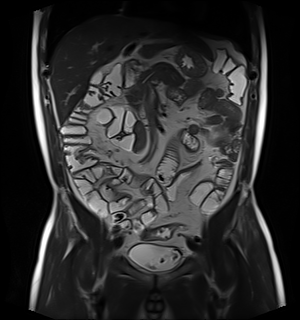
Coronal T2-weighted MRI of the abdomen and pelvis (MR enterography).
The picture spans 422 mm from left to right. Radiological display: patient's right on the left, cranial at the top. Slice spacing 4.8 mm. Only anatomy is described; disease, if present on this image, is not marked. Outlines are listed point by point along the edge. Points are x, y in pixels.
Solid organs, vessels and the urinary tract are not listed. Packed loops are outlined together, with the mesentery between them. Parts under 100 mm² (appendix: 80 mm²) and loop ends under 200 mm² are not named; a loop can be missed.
Seen on this image: the stomach on the left side, the duodenum, the small bowel on both sides, the cecum on the right side, the ascending colon on the right side, the transverse colon on the left side, the descending colon on the left side and the sigmoid colon.
The stomach occupies outline 183,47 190,47 204,59 207,70 202,76 192,77 186,74 175,61 174,56 177,55 179,49.
The duodenum occupies outline 133,58 137,59 140,63 144,63 148,66 145,69 142,69 137,76 135,77 135,82 133,85 128,88 125,88 123,78 123,63.
Small bowel, 5 separate parts: outline 172,139 174,139 178,145 179,165 177,168 178,171 174,175 170,183 167,186 163,186 161,188 165,198 168,201 168,210 159,212 151,224 146,226 141,230 135,232 131,230 123,229 117,224 112,222 109,215 102,217 95,213 88,206 86,201 79,193 73,182 73,175 81,170 93,166 99,161 97,157 93,160 88,159 82,163 77,161 77,154 84,151 87,147 91,147 95,150 97,154 96,156 98,157 100,161 102,161 99,163 101,165 110,166 111,163 121,167 126,166 135,174 154,177 156,167 164,153 168,142, excluding the area inside outline 103,177 106,177 98,185 98,186 96,188 94,186 95,183 96,183 98,181 98,180 99,180 101,178 102,178, outline 123,183 132,188 138,188 142,197 132,201 132,195 130,193 118,191 115,187 and outline 145,207 146,207 147,208 147,209 146,209 144,211 143,211 137,217 130,217 131,217 132,216 133,216 137,212 138,212 140,210 141,210 143,208 144,208; outline 112,105 119,105 126,110 130,110 145,125 146,142 145,146 139,152 127,151 115,146 105,135 105,127 97,122 97,113 102,108; outline 190,81 199,82 202,87 201,89 197,90 194,94 188,97 181,104 177,104 167,96 167,93 170,90 172,90 174,88 178,88 180,90 184,84; outline 208,87 213,89 222,89 224,91 223,97 226,97 228,101 237,106 241,111 240,123 242,125 242,139 235,162 228,159 224,154 220,152 219,148 211,143 208,138 201,132 198,132 195,135 199,140 199,148 195,152 188,152 179,140 178,134 180,130 187,128 191,124 196,124 202,128 207,129 208,134 213,140 225,134 223,132 217,132 214,130 216,125 207,125 204,123 205,119 214,115 215,111 198,108 198,99 202,91; outline 223,165 233,166 232,179 223,200 216,210 211,215 203,215 200,212 200,206 193,204 189,200 188,196 198,182 205,179 213,181 217,175 216,170.
The cecum lies at outline 96,158 97,158 97,161 94,164 80,169 71,176 66,165 66,162 70,162 75,159 78,163 82,164 88,160 93,161.
The ascending colon occupies outline 116,62 119,62 122,65 121,77 123,79 123,84 121,93 118,96 111,97 88,113 89,117 85,125 88,130 87,134 92,138 93,143 90,147 87,146 84,150 77,153 74,159 65,161 59,128 65,123 74,108 86,93 88,88 90,86 97,87.
The transverse colon occupies outline 219,49 225,49 227,51 228,60 225,66 220,70 221,73 214,73 211,67 213,63 213,59 216,55 216,52.
The descending colon occupies outline 229,55 239,64 244,65 246,69 248,83 241,105 236,105 227,98 227,95 229,93 229,82 226,76 222,74 221,70 226,66 229,60.
Sigmoid colon, 3 separate parts: outline 170,223 183,224 185,228 182,230 175,231 172,237 167,240 140,239 140,234 145,228 155,228 158,226; outline 198,161 200,162 199,164 181,180 176,190 175,197 172,200 168,200 166,196 166,188 171,183 175,175 180,170 186,167 195,165; outline 213,155 216,155 222,159 232,161 233,164 223,164 220,166 216,166 209,161 209,158.